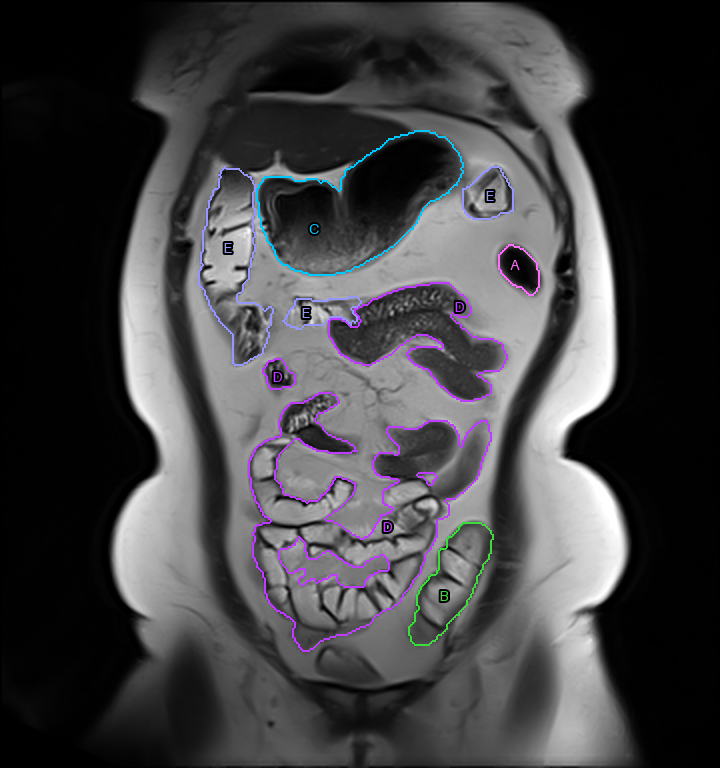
MR enterography, coronal T2-weighted HASTE, with lettered outlines.
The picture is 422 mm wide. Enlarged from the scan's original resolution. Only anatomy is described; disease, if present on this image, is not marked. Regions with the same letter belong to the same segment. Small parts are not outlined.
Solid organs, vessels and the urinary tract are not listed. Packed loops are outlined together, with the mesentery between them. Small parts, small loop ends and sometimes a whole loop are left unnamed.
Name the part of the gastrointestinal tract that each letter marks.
A: descending colon
B: sigmoid colon
C: stomach
D: small bowel
E: transverse colon